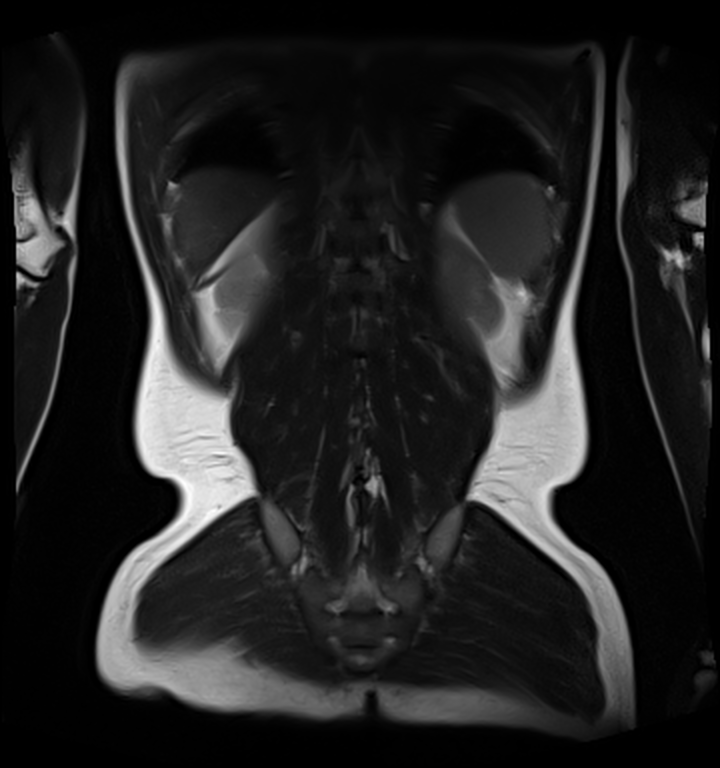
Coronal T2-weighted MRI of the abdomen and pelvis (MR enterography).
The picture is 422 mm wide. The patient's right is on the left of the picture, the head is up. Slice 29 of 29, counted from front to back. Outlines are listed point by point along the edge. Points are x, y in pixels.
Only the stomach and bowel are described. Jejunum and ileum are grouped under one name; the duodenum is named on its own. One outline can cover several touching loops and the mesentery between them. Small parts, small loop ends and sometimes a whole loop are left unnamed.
None of the segments from stomach to rectum is seen here.